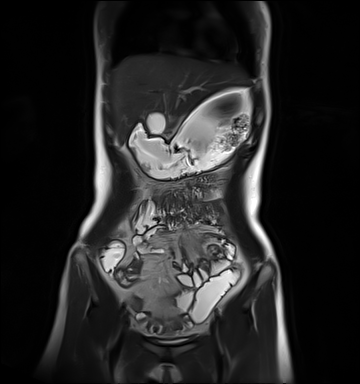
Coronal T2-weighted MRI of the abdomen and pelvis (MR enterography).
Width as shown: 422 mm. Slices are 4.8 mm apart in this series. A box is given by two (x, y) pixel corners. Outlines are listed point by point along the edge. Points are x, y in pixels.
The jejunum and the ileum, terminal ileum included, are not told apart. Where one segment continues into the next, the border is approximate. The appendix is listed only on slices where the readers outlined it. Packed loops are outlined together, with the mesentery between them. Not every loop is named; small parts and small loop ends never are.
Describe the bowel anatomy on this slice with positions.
Seen on this image: the stomach on both sides, the small intestine on both sides, the cecum on the right side, the transverse colon on both sides and the sigmoid colon.
The stomach is seen at outline (245, 84) (250, 85) (255, 100) (255, 118) (252, 134) (222, 167) (205, 174) (168, 182) (155, 181) (141, 171) (134, 157) (130, 154) (125, 145) (126, 138) (137, 119) (142, 120) (150, 134) (162, 136) (167, 140) (175, 132) (188, 111) (200, 100) (224, 87).
Small intestine, 3 separate parts: outline (182, 223) (189, 225) (196, 223) (212, 226) (223, 225) (220, 229) (225, 232) (225, 236) (235, 245) (235, 257) (232, 265) (230, 267) (225, 267) (217, 274) (213, 274) (206, 279) (193, 294) (192, 301) (187, 311) (179, 310) (172, 303) (171, 297) (182, 288) (180, 283) (174, 278) (174, 275) (180, 272) (172, 268) (173, 257) (170, 254) (169, 248) (171, 247) (174, 251) (175, 260) (181, 268) (182, 257) (178, 246) (179, 237) (181, 236) (180, 244) (185, 249) (189, 259) (194, 265) (198, 263) (197, 259) (202, 256) (203, 251) (201, 250) (201, 246) (206, 237) (204, 236) (205, 234) (203, 230) (196, 227) (183, 227) (177, 229) (174, 232) (165, 231) (162, 228) (158, 229) (146, 240) (153, 248) (163, 248) (164, 252) (162, 252) (161, 254) (143, 255) (144, 263) (141, 273) (136, 276) (138, 278) (136, 282) (128, 288) (121, 287) (114, 278) (114, 272) (118, 268) (121, 268) (127, 264) (133, 258) (133, 250) (135, 249) (135, 247) (132, 245) (131, 238) (142, 235) (153, 228) (164, 225) (175, 226); outline (130, 295) (137, 295) (142, 300) (141, 309) (150, 311) (154, 317) (166, 319) (180, 313) (187, 313) (193, 322) (193, 329) (177, 336) (151, 335) (140, 327) (125, 309) (123, 301); outline (201, 175) (212, 175) (214, 180) (214, 183) (210, 186) (204, 185) (199, 188) (203, 194) (202, 198) (195, 197) (193, 200) (190, 199) (188, 201) (183, 201) (168, 197) (167, 194) (170, 191) (180, 190) (182, 192) (185, 188) (190, 189) (193, 182) (189, 183) (186, 186) (184, 186) (183, 184) (187, 180) (199, 177).
Cecum: box (98, 239)-(126, 272).
Transverse colon: outline (136, 190) (142, 192) (142, 198) (145, 200) (162, 197) (171, 201) (197, 203) (199, 201) (225, 199) (229, 215) (222, 223) (214, 225) (202, 222) (190, 224) (182, 222) (175, 225) (164, 224) (153, 227) (142, 234) (132, 236) (134, 232) (130, 227) (129, 210) (133, 205).
The sigmoid colon is seen at outline (236, 262) (242, 268) (239, 281) (230, 287) (205, 321) (200, 324) (194, 324) (187, 312) (196, 291) (210, 277) (217, 275) (225, 268) (230, 268).